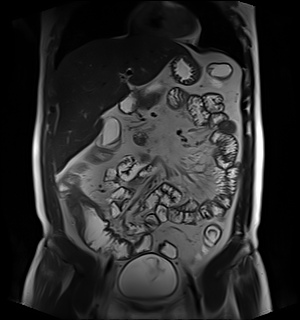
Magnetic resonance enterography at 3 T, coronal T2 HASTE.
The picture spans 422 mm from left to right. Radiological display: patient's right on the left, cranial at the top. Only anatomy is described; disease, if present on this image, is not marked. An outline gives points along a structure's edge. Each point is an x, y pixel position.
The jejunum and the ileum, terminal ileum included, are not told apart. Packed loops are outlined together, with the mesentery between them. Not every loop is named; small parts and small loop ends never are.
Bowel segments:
- Stomach: outline (160, 80) (163, 81) (164, 83) (164, 87) (162, 90) (148, 93) (145, 92) (145, 87) (149, 83); outline (186, 54) (189, 54) (201, 67) (201, 75) (199, 79) (190, 85) (177, 82) (172, 76) (170, 66) (171, 62) (177, 56)
- Duodenum: outline (134, 89) (137, 90) (138, 92) (137, 102) (133, 111) (130, 114) (125, 114) (119, 110) (118, 103) (120, 100) (125, 97) (129, 91)
- Small intestine: outline (173, 87) (181, 88) (189, 94) (202, 95) (207, 92) (213, 92) (218, 93) (223, 97) (223, 111) (236, 125) (236, 130) (233, 135) (238, 143) (236, 159) (239, 162) (240, 169) (231, 206) (223, 216) (215, 215) (210, 219) (202, 219) (194, 225) (174, 223) (169, 220) (161, 223) (151, 232) (151, 249) (125, 260) (118, 260) (109, 252) (94, 251) (90, 249) (79, 236) (75, 219) (66, 205) (66, 197) (71, 196) (69, 193) (72, 186) (77, 185) (90, 199) (102, 209) (105, 209) (108, 206) (107, 198) (111, 193) (111, 189) (103, 181) (104, 173) (107, 168) (115, 167) (125, 155) (131, 155) (138, 159) (141, 153) (146, 153) (149, 155) (151, 160) (155, 160) (155, 162) (148, 176) (142, 182) (134, 186) (135, 192) (125, 205) (119, 217) (112, 218) (109, 221) (110, 227) (122, 238) (134, 242) (139, 237) (138, 235) (128, 235) (122, 226) (125, 225) (126, 222) (139, 224) (143, 221) (143, 215) (146, 212) (141, 212) (147, 200) (146, 196) (163, 182) (173, 185) (181, 192) (182, 197) (180, 204) (186, 202) (189, 199) (193, 199) (200, 204) (207, 199) (212, 199) (215, 195) (215, 183) (212, 176) (212, 171) (216, 165) (213, 157) (213, 152) (216, 148) (216, 145) (211, 143) (209, 140) (210, 135) (215, 129) (206, 126) (196, 126) (184, 104) (176, 109) (170, 108) (166, 102) (166, 96) (168, 91), not counting the area inside outline (120, 181) (127, 183) (127, 184) (129, 186) (124, 186) (123, 185) (121, 185); outline (137, 131) (143, 131) (146, 133) (147, 139) (144, 145) (138, 145) (133, 141) (133, 135)
- Cecum: outline (65, 177) (71, 180) (71, 187) (69, 192) (66, 193) (65, 196) (61, 196) (57, 190) (57, 184) (62, 178)
- Ascending colon: outline (107, 117) (117, 118) (120, 125) (122, 126) (120, 145) (113, 152) (112, 156) (108, 160) (98, 164) (92, 164) (88, 169) (80, 175) (79, 182) (75, 185) (72, 185) (72, 180) (67, 176) (63, 177) (64, 175) (72, 165) (80, 161) (83, 156) (91, 148) (93, 142) (95, 141) (93, 140) (102, 130) (105, 122) (104, 121)
- Transverse colon: outline (212, 62) (229, 63) (233, 70) (231, 75) (225, 79) (219, 86) (216, 86) (212, 83) (212, 78) (206, 71) (207, 65)
- Sigmoid colon: outline (164, 240) (167, 240) (177, 248) (178, 254) (176, 258) (168, 258) (162, 255) (157, 250) (158, 245); outline (211, 223) (217, 224) (222, 229) (221, 237) (214, 246) (209, 249) (206, 254) (201, 256) (201, 260) (198, 261) (195, 257) (200, 253) (200, 249) (203, 243) (203, 231) (205, 227)